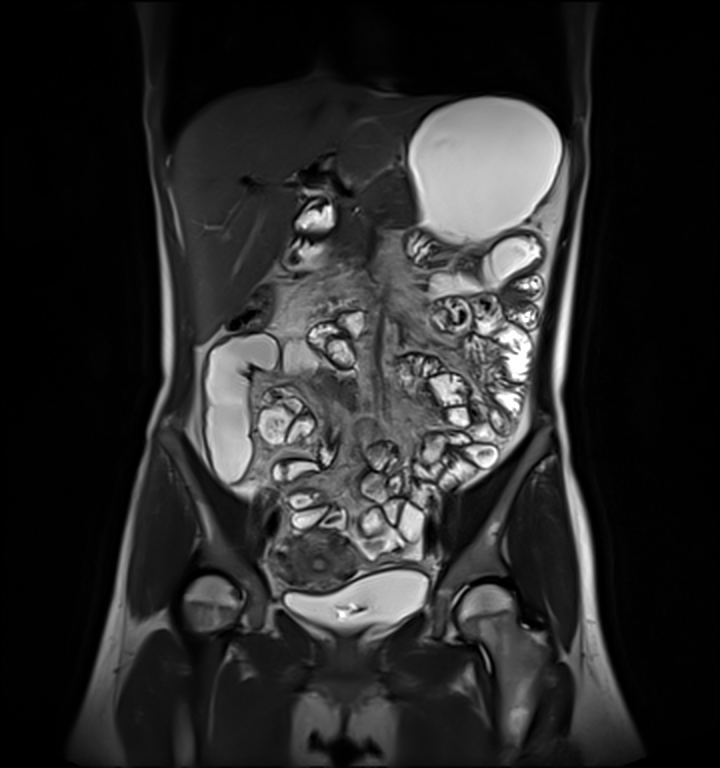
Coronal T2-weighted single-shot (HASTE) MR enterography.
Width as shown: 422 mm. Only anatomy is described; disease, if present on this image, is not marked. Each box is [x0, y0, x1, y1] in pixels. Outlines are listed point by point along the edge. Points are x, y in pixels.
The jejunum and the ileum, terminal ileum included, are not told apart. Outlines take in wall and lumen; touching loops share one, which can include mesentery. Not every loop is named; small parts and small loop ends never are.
The stomach lies in 2 separate regions: box [280, 232, 331, 277]; box [404, 94, 565, 249].
The duodenum lies at box [292, 196, 339, 235].
The small intestine appears in 5 parts: box [254, 386, 315, 447]; outline 530,272 537,272 543,285 537,298 539,321 533,332 529,379 515,431 499,442 495,465 469,485 446,491 431,506 419,543 397,553 384,553 375,561 368,561 339,535 315,527 292,529 286,496 294,490 321,490 352,516 370,505 358,493 356,483 364,469 358,447 360,420 373,420 377,433 397,444 404,460 410,459 426,430 442,427 438,408 425,395 410,395 400,383 396,375 398,356 406,352 433,354 468,384 472,381 470,364 462,357 458,336 432,327 428,317 430,300 499,294 510,282; outline 356,306 367,314 367,329 355,340 359,367 338,367 306,335 310,318 331,316 336,310; box [316, 434, 339, 471]; outline 408,230 417,230 437,240 454,256 475,254 477,257 469,267 446,265 439,269 420,269 412,265 402,247 402,236.
Transverse colon, 3 separate parts: outline 264,284 271,284 273,302 271,317 265,327 250,325 241,331 230,331 226,327 228,322 250,307 254,292; outline 340,294 355,294 359,296 359,305 336,309 331,315 327,313 319,317 308,317 306,315 308,308 312,304 320,300 329,300; outline 516,230 533,230 545,246 543,263 535,271 516,277 489,295 444,297 437,301 424,295 430,274 469,268 498,238.
The sigmoid colon appears in 2 parts: outline 250,326 277,336 280,350 292,338 303,340 309,336 313,345 323,350 338,368 357,368 357,379 348,377 336,387 327,373 292,377 281,367 275,371 256,367 247,390 251,427 245,432 253,440 255,457 241,481 228,485 216,475 208,459 198,423 202,358 218,340 228,334 237,336; box [272, 458, 319, 485].